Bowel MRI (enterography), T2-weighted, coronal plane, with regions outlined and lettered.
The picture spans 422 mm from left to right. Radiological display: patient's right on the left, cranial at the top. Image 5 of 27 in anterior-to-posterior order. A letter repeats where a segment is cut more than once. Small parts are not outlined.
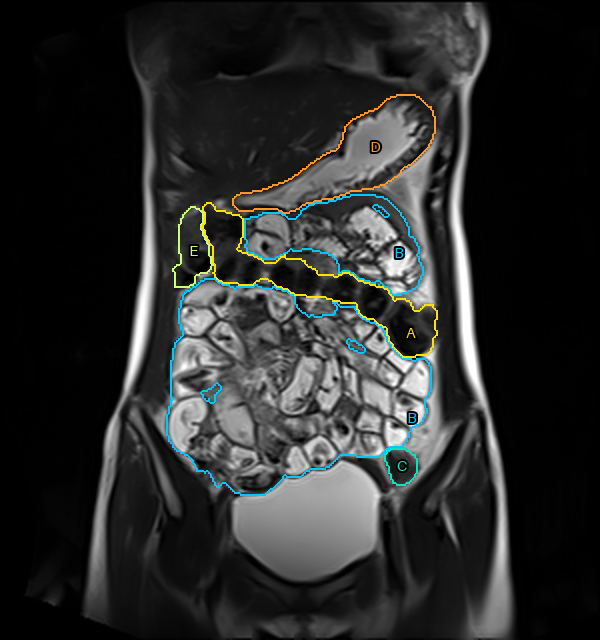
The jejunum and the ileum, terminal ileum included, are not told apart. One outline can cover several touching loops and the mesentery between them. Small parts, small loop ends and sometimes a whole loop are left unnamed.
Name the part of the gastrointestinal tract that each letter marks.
A: transverse colon
B: small intestine (jejunum and ileum)
C: sigmoid colon
D: stomach
E: ascending colon